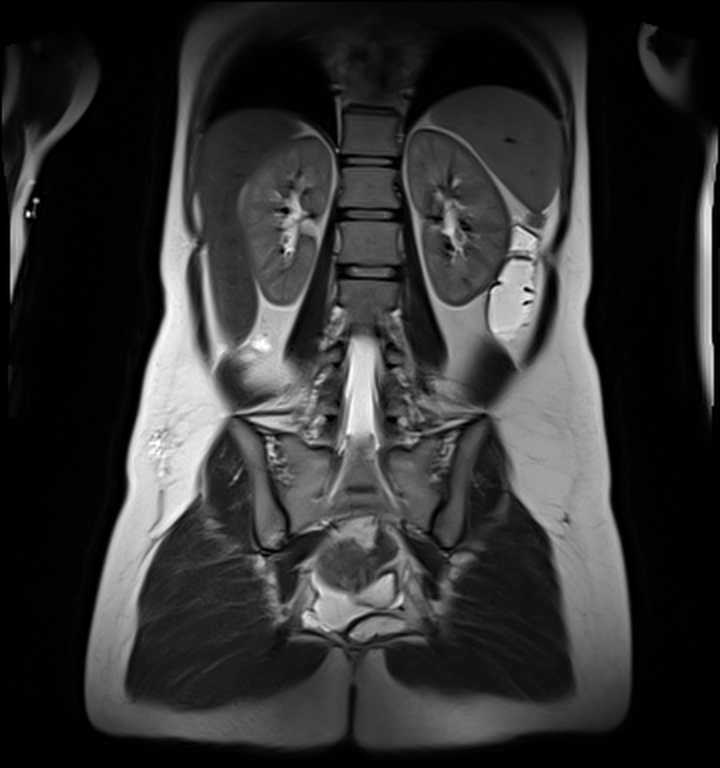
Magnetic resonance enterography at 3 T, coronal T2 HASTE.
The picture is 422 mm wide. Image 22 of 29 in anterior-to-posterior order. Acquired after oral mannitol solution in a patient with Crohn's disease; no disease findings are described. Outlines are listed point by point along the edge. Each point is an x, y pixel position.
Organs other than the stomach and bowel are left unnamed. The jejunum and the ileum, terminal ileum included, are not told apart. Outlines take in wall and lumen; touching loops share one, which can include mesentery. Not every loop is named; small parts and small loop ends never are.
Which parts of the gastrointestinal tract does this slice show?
Seen on this image: the descending colon on the patient's left, the sigmoid colon and the rectum.
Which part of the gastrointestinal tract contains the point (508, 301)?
Descending colon.
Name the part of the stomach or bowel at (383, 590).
Rectum.
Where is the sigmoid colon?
Outline 382,530 387,530 395,542 395,555 387,563 380,563 374,551 374,536.